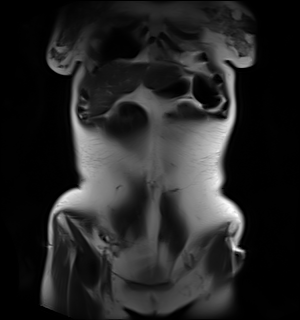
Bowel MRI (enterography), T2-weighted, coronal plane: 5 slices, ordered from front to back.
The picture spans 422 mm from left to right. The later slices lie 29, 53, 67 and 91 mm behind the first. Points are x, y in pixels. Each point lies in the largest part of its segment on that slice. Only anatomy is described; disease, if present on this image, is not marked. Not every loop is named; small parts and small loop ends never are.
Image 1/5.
Stomach (180, 88), small intestine (108, 237), transverse colon (205, 93).
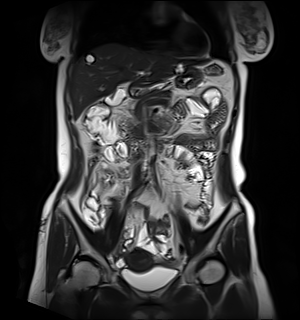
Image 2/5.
Stomach (192, 77), duodenum (179, 108), small intestine (197, 168), cecum (88, 215), ascending colon (95, 151), transverse colon (96, 124), sigmoid colon (202, 220).
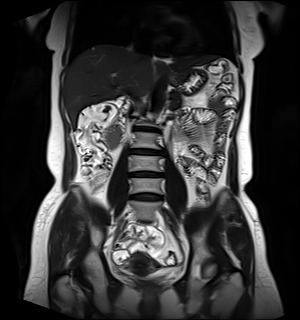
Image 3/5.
Stomach (190, 81), duodenum (121, 122), small intestine (199, 173), cecum (97, 169), ascending colon (87, 136), transverse colon (222, 67), descending colon (226, 83), sigmoid colon (171, 260).
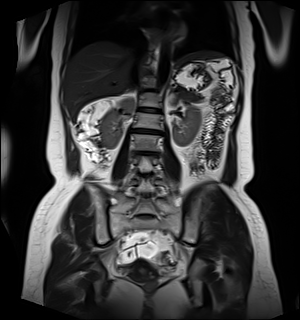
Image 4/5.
Stomach (192, 76), small intestine (208, 127), ascending colon (88, 135), transverse colon (223, 64), descending colon (227, 80), sigmoid colon (165, 259).
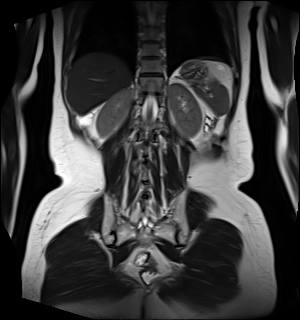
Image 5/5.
Stomach (192, 70), ascending colon (86, 120), descending colon (209, 122), rectum (149, 274).
Course from stomach to rectum: stomach on images 1, 2, 3, 4 and 5; duodenum on images 2 and 3; small intestine on images 1, 2, 3 and 4; cecum on images 2 and 3; ascending colon on images 2, 3, 4 and 5; transverse colon on images 1, 2, 3 and 4; descending colon on images 3, 4 and 5; sigmoid colon on images 2, 3 and 4; rectum on image 5.